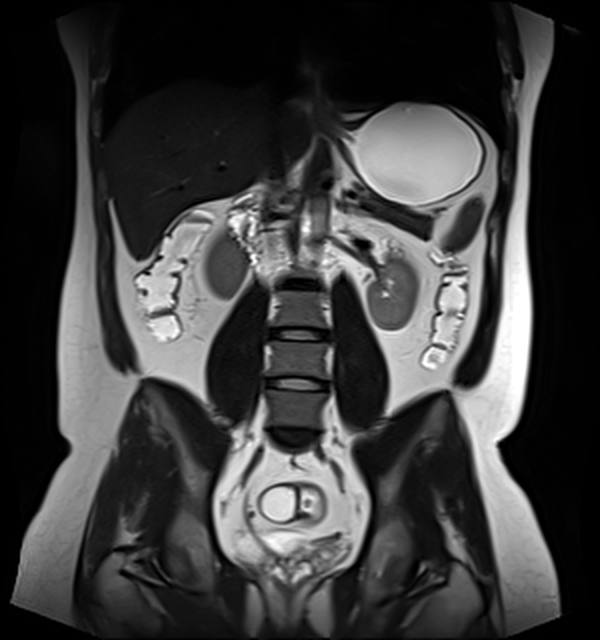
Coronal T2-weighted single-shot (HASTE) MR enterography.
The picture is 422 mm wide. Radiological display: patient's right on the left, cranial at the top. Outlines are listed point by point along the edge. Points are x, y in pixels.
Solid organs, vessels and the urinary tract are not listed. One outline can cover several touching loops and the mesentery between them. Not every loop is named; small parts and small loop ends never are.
The slice passes through the stomach to the left of the midline, the duodenum to the right of the midline, the ascending colon to the right of the midline, the transverse colon to the right of the midline, the descending colon to the left of the midline and the sigmoid colon.
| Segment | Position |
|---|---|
| stomach | outline 396,100 445,104 479,132 485,146 485,161 479,177 469,187 431,205 404,205 376,195 352,171 344,159 340,143 344,130 |
| duodenum | outline 244,192 259,194 259,219 263,228 263,253 259,267 250,265 244,246 232,237 226,227 228,206 236,196 |
| ascending colon | outline 172,226 176,234 193,234 201,239 187,260 177,292 175,311 181,320 183,333 175,341 158,343 144,325 132,280 154,259 164,234 |
| transverse colon | outline 194,208 207,208 213,212 211,227 201,237 193,233 176,233 174,222 |
| descending colon | outline 432,252 451,254 465,264 469,268 469,287 465,319 457,336 457,345 443,365 435,371 428,371 418,363 418,356 428,345 434,294 444,273 444,268 430,259 |
| sigmoid colon | outline 282,482 315,484 323,490 325,499 322,497 319,500 309,519 272,523 258,511 256,498 264,488 |